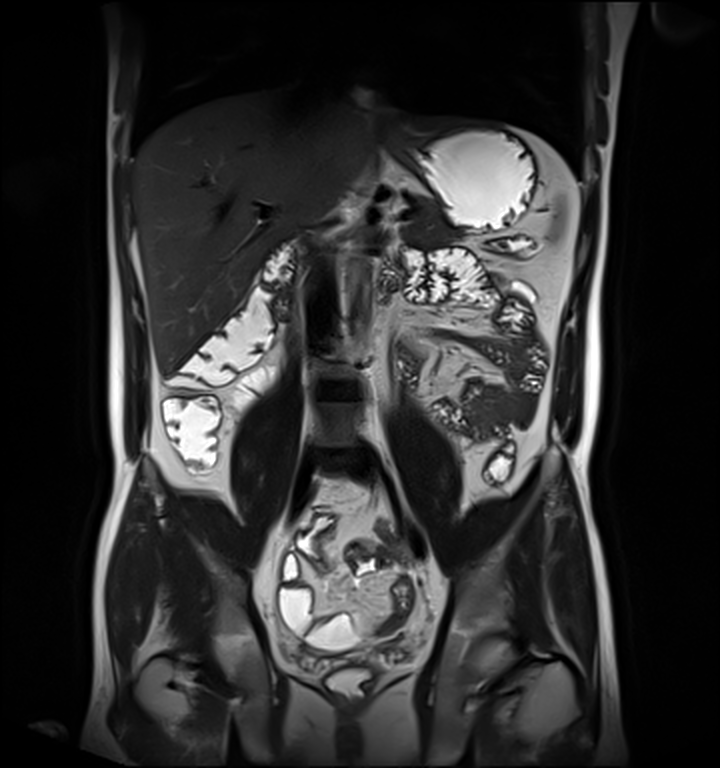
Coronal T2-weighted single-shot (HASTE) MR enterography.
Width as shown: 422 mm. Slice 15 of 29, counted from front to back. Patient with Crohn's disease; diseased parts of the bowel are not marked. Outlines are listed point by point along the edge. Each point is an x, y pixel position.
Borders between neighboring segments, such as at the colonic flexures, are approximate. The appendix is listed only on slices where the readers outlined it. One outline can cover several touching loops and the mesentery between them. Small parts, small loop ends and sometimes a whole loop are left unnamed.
Seen on this image: the stomach on the patient's left, the duodenum, the small bowel on both sides of the midline, the ascending colon on the patient's right, the transverse colon on both sides of the midline, the descending colon on the patient's left, the sigmoid colon and the rectum.
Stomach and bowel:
- Stomach: outline (470, 124) (509, 130) (523, 138) (537, 156) (539, 181) (531, 205) (523, 217) (501, 231) (468, 233) (450, 225) (442, 204) (412, 171) (412, 152) (416, 148) (438, 134)
- Duodenum: outline (290, 238) (299, 238) (303, 242) (305, 255) (293, 286) (293, 317) (287, 329) (278, 331) (274, 339) (268, 313) (270, 296) (256, 284) (266, 254); outline (400, 248) (405, 248) (405, 273) (401, 285) (389, 297) (378, 299) (374, 291) (376, 272) (380, 264)
- Small bowel: outline (256, 364) (273, 366) (277, 370) (277, 379) (251, 405) (234, 409) (230, 403) (234, 380); outline (290, 548) (297, 550) (301, 577) (313, 588) (313, 615) (319, 618) (349, 612) (355, 616) (363, 639) (353, 651) (332, 655) (312, 649) (282, 623) (276, 609) (278, 568) (284, 552); outline (354, 538) (373, 538) (393, 552) (389, 565) (364, 575) (359, 583) (354, 583) (352, 572) (342, 559) (344, 544); outline (402, 574) (409, 576) (413, 584) (415, 605) (409, 617) (395, 631) (378, 635) (378, 628) (394, 613) (390, 588); outline (398, 342) (407, 344) (423, 356) (419, 385) (415, 391) (404, 389) (392, 375) (390, 362); outline (446, 244) (467, 246) (506, 284) (521, 280) (537, 292) (533, 309) (539, 333) (549, 348) (549, 369) (531, 425) (525, 431) (514, 429) (505, 439) (469, 447) (464, 447) (430, 413) (430, 404) (442, 396) (457, 402) (468, 376) (481, 376) (492, 384) (504, 383) (502, 372) (493, 363) (454, 337) (491, 336) (494, 328) (490, 316) (485, 309) (457, 303) (414, 305) (400, 293) (406, 273) (406, 248) (433, 250)
- Ascending colon: outline (232, 314) (243, 314) (262, 326) (271, 326) (273, 345) (229, 385) (213, 390) (223, 412) (219, 457) (205, 477) (192, 477) (162, 429) (162, 378) (175, 372)
- Transverse colon: outline (254, 286) (259, 286) (269, 296) (267, 313) (271, 325) (262, 325) (246, 315) (244, 300); outline (516, 232) (533, 238) (531, 257) (518, 259) (484, 249) (486, 240)
- Descending colon: outline (506, 438) (517, 444) (515, 471) (503, 485) (490, 487) (482, 479) (482, 466)
- Sigmoid colon: outline (316, 506) (335, 514) (337, 525) (333, 539) (323, 546) (325, 561) (310, 563) (294, 547) (294, 534) (310, 523)
- Rectum: outline (348, 662) (365, 662) (379, 672) (375, 685) (363, 699) (344, 699) (322, 685) (326, 672)